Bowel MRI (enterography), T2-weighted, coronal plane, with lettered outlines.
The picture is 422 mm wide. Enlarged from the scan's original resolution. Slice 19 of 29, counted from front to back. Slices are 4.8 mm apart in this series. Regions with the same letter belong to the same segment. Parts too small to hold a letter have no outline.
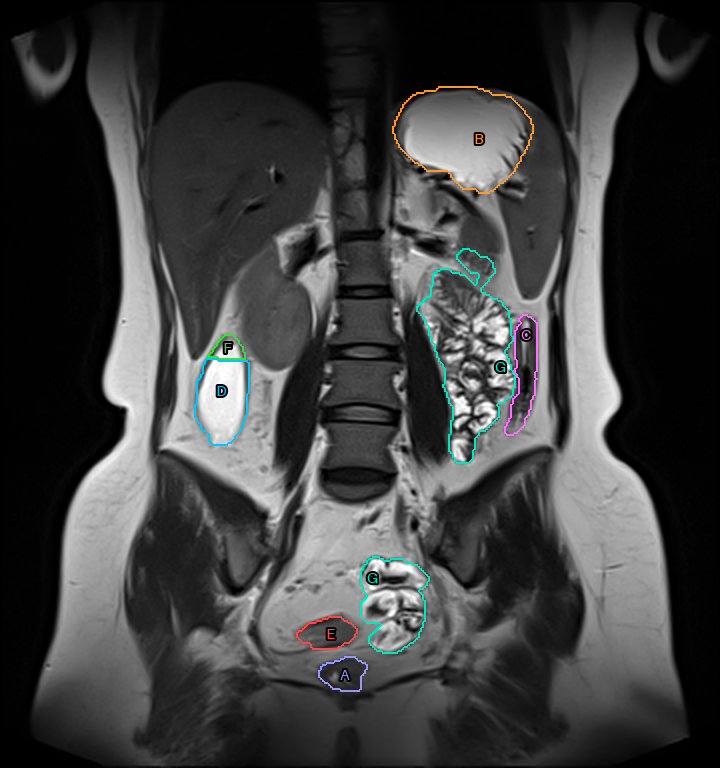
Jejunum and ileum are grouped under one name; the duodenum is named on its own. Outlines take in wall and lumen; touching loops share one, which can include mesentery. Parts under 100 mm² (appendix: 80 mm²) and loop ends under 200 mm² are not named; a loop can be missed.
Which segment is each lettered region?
A: rectum
B: stomach
C: descending colon
D: ascending colon
E: sigmoid colon
F: transverse colon
G: small bowel